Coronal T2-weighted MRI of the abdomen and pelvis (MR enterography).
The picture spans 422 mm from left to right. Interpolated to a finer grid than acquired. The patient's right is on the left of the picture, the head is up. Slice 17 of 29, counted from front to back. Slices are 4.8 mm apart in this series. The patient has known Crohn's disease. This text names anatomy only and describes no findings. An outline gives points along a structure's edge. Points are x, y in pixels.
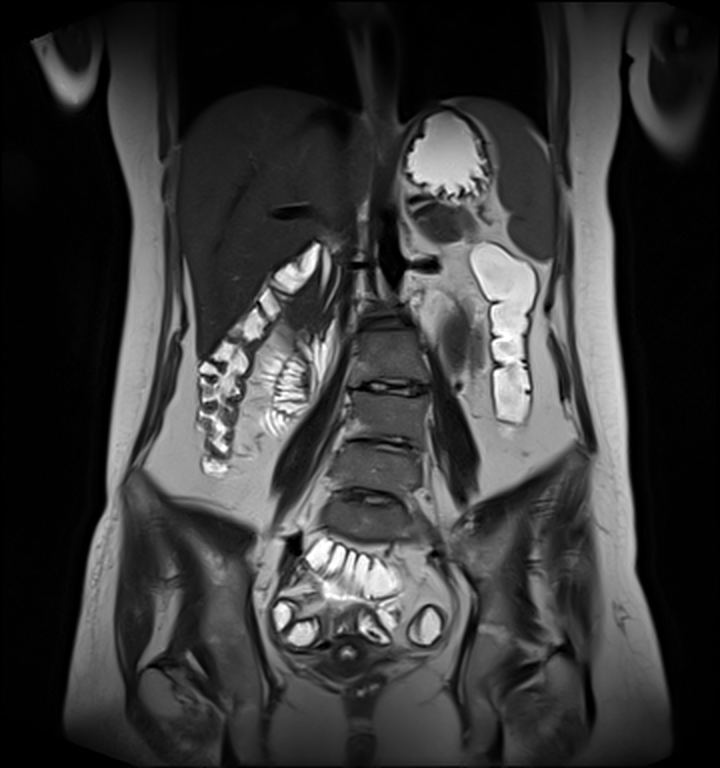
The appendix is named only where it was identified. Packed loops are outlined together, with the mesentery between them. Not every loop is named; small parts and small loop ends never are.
The stomach occupies outline 444,106 465,114 479,128 493,172 487,191 463,205 444,205 424,195 400,169 402,154 420,120.
The duodenum appears in 2 parts: outline 310,240 319,240 323,244 317,271 295,297 276,295 266,287 270,274; outline 306,328 329,330 333,338 333,361 325,381 319,385 310,381 308,366 288,343 290,334.
The small intestine appears in 2 parts: outline 272,354 299,362 311,388 309,401 301,415 279,435 268,433 260,423 264,410 272,403 272,392 260,373 260,364; outline 320,536 379,556 399,570 401,587 395,598 399,602 399,623 385,645 365,635 340,635 334,631 334,620 344,608 352,604 373,608 373,601 361,597 349,601 308,597 307,577 295,587 288,587 285,593 301,600 297,614 300,618 327,612 325,633 307,647 292,647 274,631 268,615 270,604 304,552.
The ascending colon lies at outline 248,310 257,329 267,335 253,354 253,369 239,404 227,471 221,477 212,477 200,469 204,436 196,429 198,364.
The transverse colon is seen at outline 264,290 275,292 281,310 279,319 269,331 258,329 252,313 260,292.
The descending colon occupies outline 486,240 505,246 533,264 539,276 539,295 531,312 527,338 533,403 529,419 511,433 504,431 492,411 488,302 468,267 468,252.
The sigmoid colon occupies outline 424,604 439,606 447,616 445,635 429,649 416,647 406,639 408,622.
Rectum: outline 376,672 385,676 385,683 375,693 354,697 348,691 352,682.